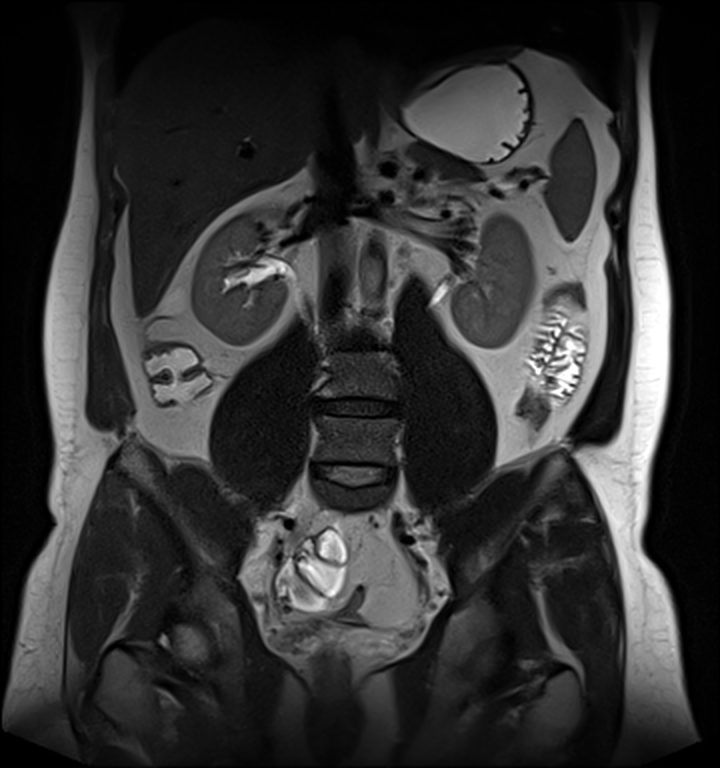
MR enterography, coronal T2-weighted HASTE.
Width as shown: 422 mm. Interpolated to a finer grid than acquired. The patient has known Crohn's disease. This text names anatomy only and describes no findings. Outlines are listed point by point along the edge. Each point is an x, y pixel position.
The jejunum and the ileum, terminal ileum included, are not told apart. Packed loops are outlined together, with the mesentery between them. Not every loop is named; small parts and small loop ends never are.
Seen on this image: the stomach on the patient's left, the jejunum/ileum on both sides of the midline, the ascending colon on the patient's right, the descending colon on the patient's left, the sigmoid colon and the rectum.
The stomach lies at outline (480, 60) (515, 64) (527, 78) (533, 96) (533, 125) (527, 139) (505, 161) (491, 165) (470, 163) (444, 153) (416, 139) (398, 123) (402, 100) (454, 68).
Jejunum/ileum, 2 separate parts: outline (326, 526) (337, 526) (349, 548) (345, 589) (323, 613) (286, 609) (274, 599) (272, 578) (304, 538); outline (544, 314) (567, 316) (579, 324) (587, 336) (587, 353) (579, 385) (561, 407) (544, 403) (532, 385) (534, 378) (526, 365) (536, 328).
The ascending colon lies at outline (162, 300) (177, 300) (187, 306) (175, 331) (201, 350) (213, 376) (209, 389) (171, 407) (154, 403) (140, 359) (144, 326).
Descending colon, 2 separate parts: outline (526, 386) (533, 386) (543, 403) (551, 408) (539, 431) (534, 431) (527, 421) (514, 415) (514, 406); outline (570, 280) (579, 280) (583, 284) (585, 301) (574, 301) (569, 297) (558, 297) (555, 301) (546, 299) (546, 294) (554, 286).
The sigmoid colon lies at outline (358, 584) (365, 586) (365, 601) (359, 613) (367, 625) (352, 627) (338, 623) (334, 614) (346, 605).
Rectum: outline (322, 650) (345, 654) (351, 664) (351, 683) (347, 691) (337, 697) (324, 695) (314, 681) (312, 658).